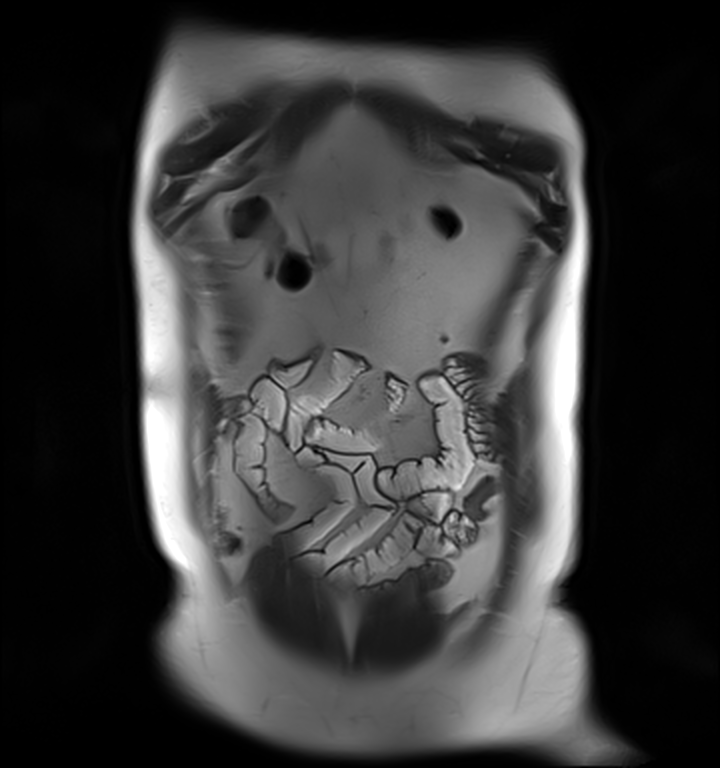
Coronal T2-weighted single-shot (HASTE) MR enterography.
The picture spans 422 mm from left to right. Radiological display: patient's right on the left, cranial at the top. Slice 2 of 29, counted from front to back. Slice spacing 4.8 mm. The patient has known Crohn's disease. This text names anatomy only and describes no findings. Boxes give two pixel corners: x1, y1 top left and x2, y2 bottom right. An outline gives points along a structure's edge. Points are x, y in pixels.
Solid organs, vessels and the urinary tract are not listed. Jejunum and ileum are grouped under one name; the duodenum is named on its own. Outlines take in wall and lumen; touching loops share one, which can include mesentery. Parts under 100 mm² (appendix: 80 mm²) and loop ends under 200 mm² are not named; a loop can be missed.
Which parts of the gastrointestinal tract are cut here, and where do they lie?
The small intestine lies in 2 separate regions: outline 312,348 321,348 323,357 298,390 307,390 314,383 334,348 361,354 369,360 371,369 362,373 347,393 323,413 338,424 369,430 379,440 375,459 382,466 435,454 438,449 432,429 432,406 416,389 416,378 422,372 437,370 450,352 473,352 487,362 489,373 483,380 483,389 485,399 495,406 501,459 497,463 480,463 457,494 455,503 459,506 484,474 493,474 499,480 499,491 487,502 489,515 479,524 477,541 462,549 451,562 453,575 445,585 420,589 405,581 394,581 381,587 354,589 338,587 312,575 274,545 274,538 278,532 307,520 330,501 328,482 313,469 300,467 284,444 270,435 265,444 265,479 276,498 293,506 289,519 274,523 232,471 232,440 222,437 216,429 220,402 245,394 266,371 270,360 291,362, excluding the area inside outline 384,528 387,528 387,531 379,539 374,539 and outline 408,554 417,554 421,558 419,563 416,563 415,565 408,565 405,569 398,569; box x1=384 y1=372 x2=407 y2=413.
The transverse colon appears in 2 parts: outline 248,196 263,196 271,204 275,219 285,230 283,247 297,250 309,260 313,275 309,285 301,291 286,291 273,277 266,277 266,268 271,264 275,270 280,261 282,248 279,245 263,237 245,241 234,241 230,237 224,210; box x1=428 y1=202 x2=463 y2=241.